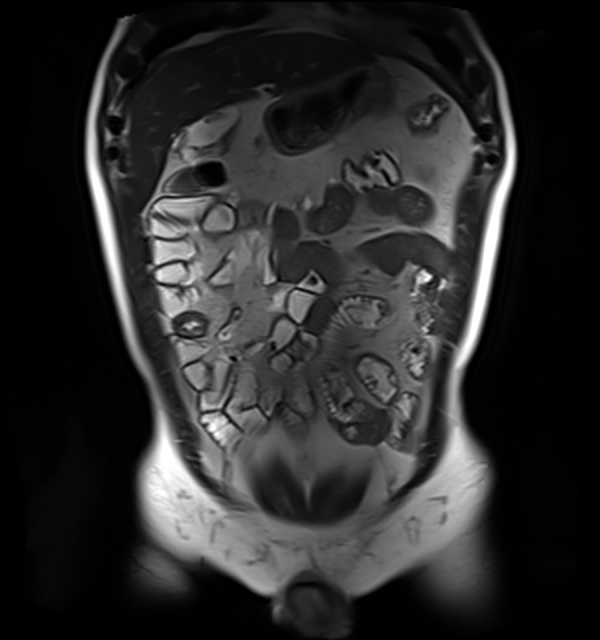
Coronal T2-weighted MRI of the abdomen and pelvis (MR enterography).
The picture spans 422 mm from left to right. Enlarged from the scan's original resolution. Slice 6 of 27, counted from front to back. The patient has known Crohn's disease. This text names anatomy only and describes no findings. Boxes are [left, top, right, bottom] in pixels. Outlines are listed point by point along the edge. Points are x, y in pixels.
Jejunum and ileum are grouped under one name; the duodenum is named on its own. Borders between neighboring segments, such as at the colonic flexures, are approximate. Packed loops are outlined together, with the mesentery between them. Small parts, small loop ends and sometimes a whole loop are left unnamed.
This slice shows the stomach, the small intestine (jejunum and ileum) on both sides, the ascending colon on the right side and the transverse colon on both sides.
The stomach occupies outline 362,64 377,64 391,78 391,97 383,113 368,113 346,123 323,145 307,153 284,155 272,145 262,116 274,100 290,92 323,86.
Small intestine (jejunum and ileum), 5 separate parts: outline 332,182 343,184 353,196 351,221 339,231 308,231 301,240 304,244 321,242 339,258 337,283 327,297 337,302 348,294 367,294 389,302 389,313 375,329 348,325 333,334 339,338 335,359 357,397 372,404 376,403 374,398 354,373 354,360 368,352 387,360 397,374 399,389 419,396 419,409 413,425 399,449 387,443 352,445 330,425 326,408 320,403 305,431 292,435 277,419 272,419 263,433 244,435 233,449 224,451 200,427 196,392 184,381 168,341 170,320 158,309 158,296 150,275 146,239 148,208 162,196 223,194 232,204 240,200 275,200 303,216 310,208 321,210 324,207 324,190, not counting the area inside outline 248,230 259,232 263,238 263,269 259,281 264,288 271,288 269,309 275,315 263,339 250,341 241,349 224,349 213,361 208,361 206,354 210,346 204,338 208,335 210,320 192,307 202,297 202,290 196,284 206,270 198,259 198,244 192,234 227,238 234,232 and outline 262,352 267,356 267,367 278,376 295,372 315,356 315,383 296,381 289,389 262,389 258,376 251,369 242,367 242,362; box [208, 250, 239, 287]; outline 232,306 241,308 241,317 237,320 233,337 227,343 220,343 216,339 216,332 228,319; outline 380,234 433,234 453,252 453,263 443,272 447,285 439,302 433,335 427,338 431,353 421,381 410,377 400,357 402,346 420,335 410,299 412,274 420,266 410,261 399,273 386,273 356,253 358,246; box [364, 186, 433, 225].
The ascending colon occupies box [160, 162, 225, 195].
The transverse colon appears in 4 parts: box [178, 104, 243, 161]; box [298, 194, 313, 213]; box [340, 150, 401, 195]; box [406, 94, 449, 133].